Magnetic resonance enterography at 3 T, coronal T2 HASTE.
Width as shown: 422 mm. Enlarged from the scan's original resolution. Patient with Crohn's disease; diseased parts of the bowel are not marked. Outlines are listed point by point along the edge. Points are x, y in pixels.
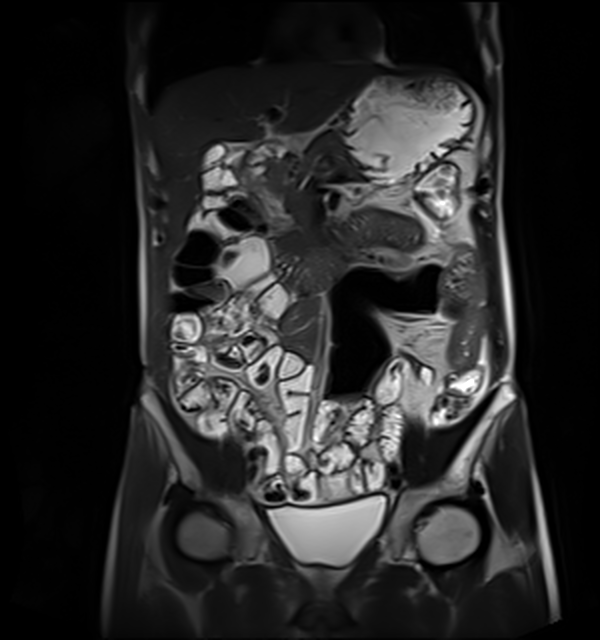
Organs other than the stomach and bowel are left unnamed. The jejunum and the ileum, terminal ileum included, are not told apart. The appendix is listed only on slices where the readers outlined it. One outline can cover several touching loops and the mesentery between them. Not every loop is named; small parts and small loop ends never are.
Seen on this image: the stomach on both sides of the midline, the duodenum, the small intestine on both sides of the midline, the ascending colon to the right of the midline, the transverse colon on both sides of the midline and the sigmoid colon.
Stomach, 2 separate parts: outline 260,138 279,140 293,154 287,166 291,176 287,185 273,192 283,198 283,207 289,214 287,221 270,219 268,212 254,199 240,179 240,162 244,152; outline 382,74 433,74 451,78 469,92 477,115 469,139 459,149 436,161 423,173 395,183 374,185 348,155 338,120 352,98 372,78.
Duodenum: outline 352,214 361,214 363,218 363,247 359,251 365,254 365,261 350,263 323,291 307,295 288,293 284,284 274,277 266,238 277,238 275,249 280,256 293,254 301,258 316,246 329,246 332,230 340,222 349,224.
The small intestine lies in 3 separate regions: outline 234,292 239,292 256,314 275,318 276,322 302,296 315,296 319,300 321,317 317,343 311,356 311,363 317,368 311,390 312,414 322,398 351,406 363,400 366,394 375,392 392,358 401,352 403,361 413,368 415,377 406,379 399,392 397,403 405,412 399,421 407,426 407,441 403,444 399,463 389,470 391,481 385,491 354,497 345,505 324,503 317,507 302,507 287,501 270,503 260,493 262,464 241,439 204,441 192,431 192,416 176,403 172,358 166,339 168,324 176,312 205,316, minus the area inside outline 206,354 207,354 207,359 209,360 209,363 211,364 211,365 213,366 213,367 215,368 218,372 221,372 222,374 227,374 229,377 216,377 215,375 212,377 212,372 208,369 208,362 206,361, outline 236,382 245,384 256,392 261,392 273,382 273,401 283,410 281,431 287,442 285,451 278,441 278,428 270,412 257,397 254,397 245,387 240,387 and outline 308,424 309,424 309,445 307,446 307,449 305,451 302,451 304,449 304,446 306,445 306,430 308,429; outline 362,208 391,210 413,218 421,226 423,243 415,249 392,249 373,243 366,245 362,231 364,218 360,213; outline 454,242 471,246 485,268 485,301 481,307 487,312 487,333 481,340 479,356 483,381 471,395 444,389 442,385 442,378 450,369 446,361 450,324 442,323 436,308 444,291 444,268 452,263 456,254 462,253 452,247.
The ascending colon appears in 2 parts: outline 190,230 207,230 215,238 217,257 211,265 231,286 231,293 205,315 178,311 172,305 174,288 170,283 170,262; outline 230,186 245,188 265,212 261,231 238,231 227,223 222,223 214,215 216,208 226,205 224,192.
Transverse colon, 2 separate parts: outline 230,146 239,146 243,150 243,157 235,170 241,185 230,185 223,192 225,205 216,207 213,215 238,232 263,230 273,277 283,284 288,294 293,294 289,309 277,317 256,313 239,291 232,291 232,286 212,265 218,257 218,242 207,229 188,231 186,227 188,214 202,205 202,178 206,170 213,168; outline 440,160 453,160 461,170 459,207 441,237 424,243 422,226 413,217 402,214 408,209 406,204 414,182.
Sigmoid colon, 3 separate parts: outline 428,264 441,268 443,272 443,291 437,307 429,313 376,309 381,323 389,330 391,355 383,371 365,395 351,405 324,399 322,392 328,383 332,341 328,303 330,284 350,266 375,266 395,272 423,268; outline 402,352 409,352 414,358 419,358 422,364 429,364 435,370 435,381 429,387 424,387 418,381 414,368 404,361; outline 444,390 469,396 471,401 455,423 447,427 434,427 428,414 434,398.